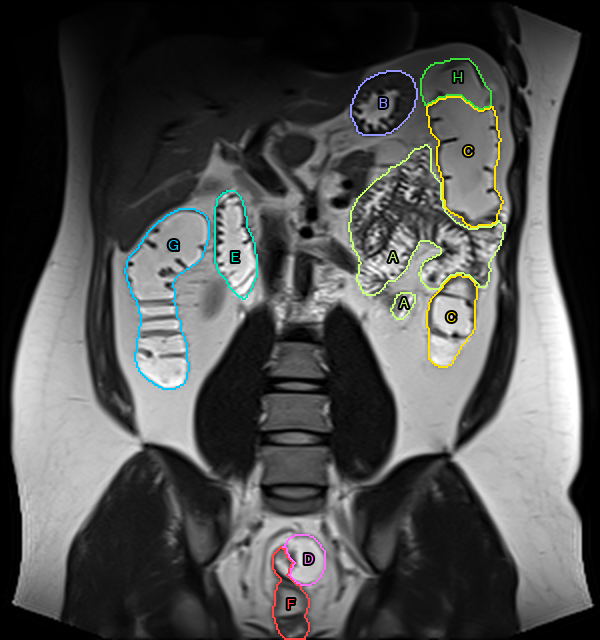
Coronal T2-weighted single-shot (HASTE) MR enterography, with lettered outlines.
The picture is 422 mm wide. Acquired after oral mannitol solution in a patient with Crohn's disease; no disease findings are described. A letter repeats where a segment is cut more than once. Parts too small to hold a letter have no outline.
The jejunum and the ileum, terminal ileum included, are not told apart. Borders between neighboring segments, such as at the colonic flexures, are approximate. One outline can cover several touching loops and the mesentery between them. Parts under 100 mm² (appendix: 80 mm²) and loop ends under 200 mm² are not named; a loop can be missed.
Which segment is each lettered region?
A: small intestine
B: stomach
C: descending colon
D: sigmoid colon
E: duodenum
F: rectum
G: ascending colon
H: transverse colon